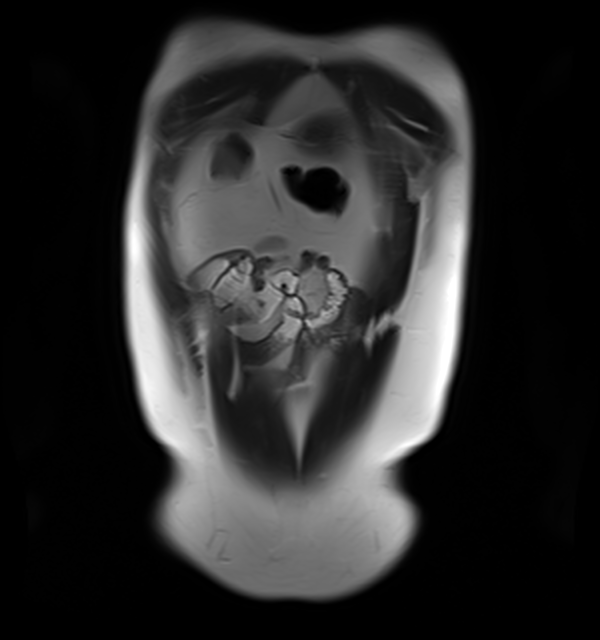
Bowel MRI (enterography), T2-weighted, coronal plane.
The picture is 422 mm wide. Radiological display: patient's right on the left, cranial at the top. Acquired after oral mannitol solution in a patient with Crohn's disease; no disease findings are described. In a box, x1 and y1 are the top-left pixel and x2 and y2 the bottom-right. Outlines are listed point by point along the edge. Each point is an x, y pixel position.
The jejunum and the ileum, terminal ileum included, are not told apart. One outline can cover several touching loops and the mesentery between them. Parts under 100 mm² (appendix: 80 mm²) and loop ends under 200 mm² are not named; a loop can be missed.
The slice passes through the stomach, the small intestine (jejunum and ileum) on both sides and the transverse colon on both sides.
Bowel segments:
- Stomach: box x1=292 y1=112 x2=347 y2=157
- Small intestine (jejunum and ileum): outline 236,248 247,250 254,258 274,254 289,256 287,261 270,267 265,272 266,278 282,268 297,270 304,250 323,254 329,258 329,265 339,270 347,283 361,294 365,304 363,317 341,343 330,345 323,342 307,381 292,385 281,393 268,393 263,387 250,383 246,372 258,368 291,368 294,344 290,343 273,359 259,365 242,361 236,347 236,338 255,342 267,336 282,319 280,304 273,308 271,317 257,325 224,323 208,294 186,281 208,258, excluding the area inside outline 312,266 323,272 327,286 323,305 313,317 308,315 306,302 298,295 300,274, outline 244,286 249,286 253,291 241,305 234,307 234,300 and outline 324,326 331,326 331,331 330,331 327,335 324,335 323,337 322,337 322,332 324,331; box x1=254 y1=236 x2=287 y2=253
- Transverse colon: box x1=210 y1=134 x2=253 y2=179; box x1=278 y1=164 x2=349 y2=215